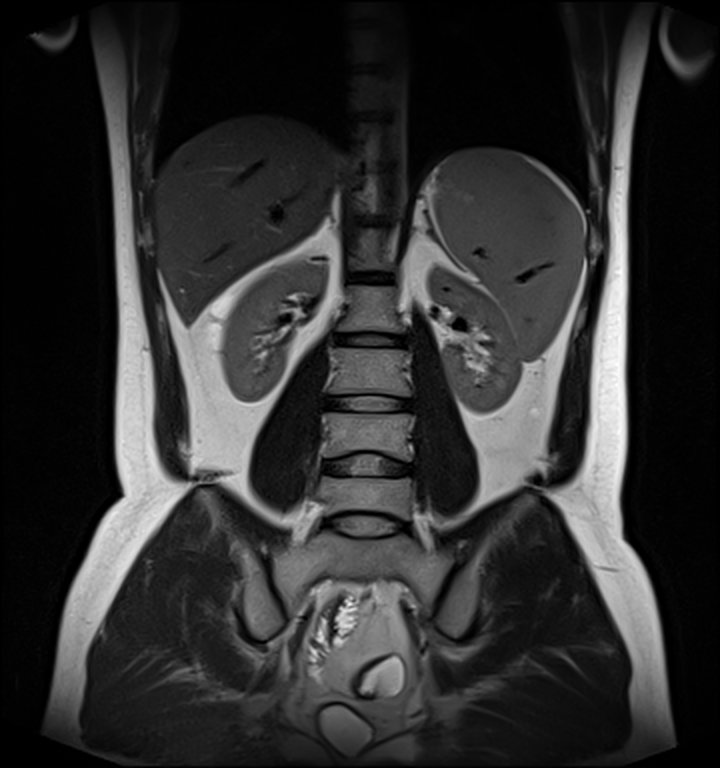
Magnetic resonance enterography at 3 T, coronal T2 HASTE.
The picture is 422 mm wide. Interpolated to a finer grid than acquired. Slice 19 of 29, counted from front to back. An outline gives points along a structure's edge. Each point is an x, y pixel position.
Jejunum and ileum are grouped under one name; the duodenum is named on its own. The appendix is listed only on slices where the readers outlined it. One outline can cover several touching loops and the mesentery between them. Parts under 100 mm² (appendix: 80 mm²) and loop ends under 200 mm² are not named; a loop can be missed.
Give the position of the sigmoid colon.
Outline 390,652 399,654 407,666 405,687 399,695 392,695 378,669 376,658.
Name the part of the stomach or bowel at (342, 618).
Small intestine.
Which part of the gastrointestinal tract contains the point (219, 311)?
Ascending colon.
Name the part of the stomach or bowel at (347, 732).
Rectum.
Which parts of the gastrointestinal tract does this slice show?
The slice passes through the small intestine, the ascending colon to the right of the midline, the sigmoid colon and the rectum.